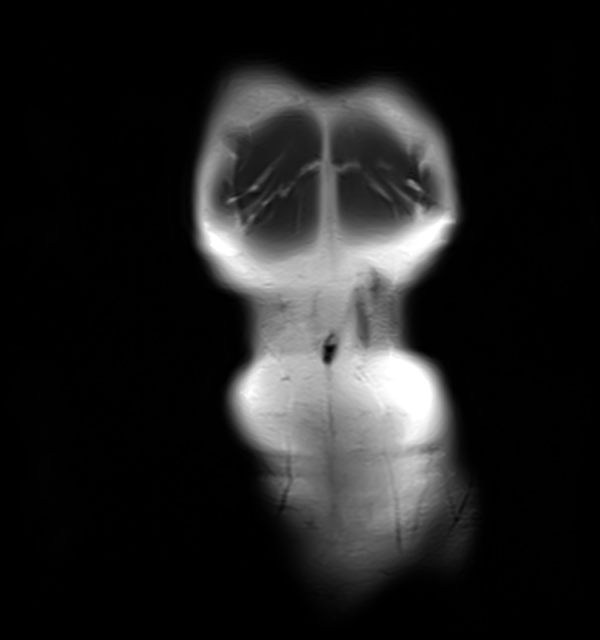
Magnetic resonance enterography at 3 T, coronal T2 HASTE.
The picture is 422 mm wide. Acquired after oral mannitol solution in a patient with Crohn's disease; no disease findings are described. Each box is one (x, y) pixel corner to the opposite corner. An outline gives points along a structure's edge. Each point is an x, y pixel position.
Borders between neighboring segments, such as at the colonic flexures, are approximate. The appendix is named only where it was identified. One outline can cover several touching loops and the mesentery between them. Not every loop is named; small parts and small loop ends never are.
This image shows no part of the stomach, small intestine, colon or rectum.